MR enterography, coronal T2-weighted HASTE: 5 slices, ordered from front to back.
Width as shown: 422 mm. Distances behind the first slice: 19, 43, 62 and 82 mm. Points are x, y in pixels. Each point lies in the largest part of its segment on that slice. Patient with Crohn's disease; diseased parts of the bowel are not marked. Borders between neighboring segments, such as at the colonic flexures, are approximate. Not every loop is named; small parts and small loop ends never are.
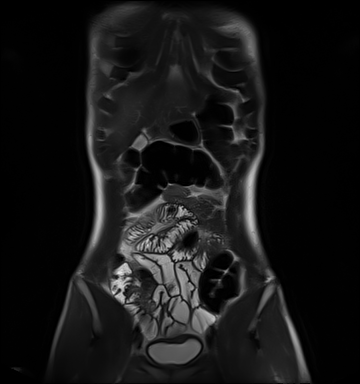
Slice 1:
Stomach (185, 131), small intestine (jejunum and ileum) (163, 258), cecum (118, 281), transverse colon (160, 164), sigmoid colon (221, 282).
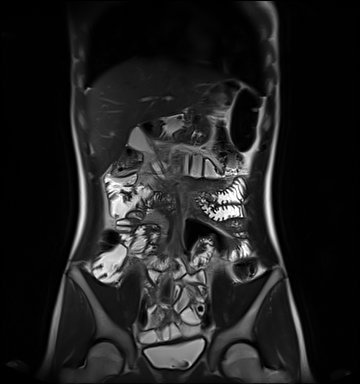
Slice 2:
Stomach (192, 128), small intestine (jejunum and ileum) (233, 197), cecum (112, 276), ascending colon (114, 254), transverse colon (123, 194), descending colon (245, 112), sigmoid colon (194, 228).
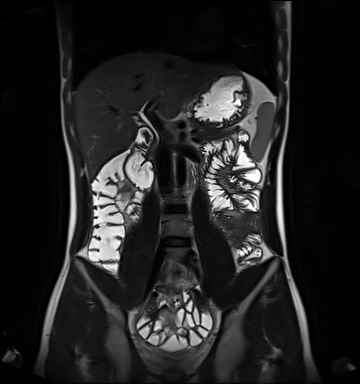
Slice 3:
Stomach (225, 103), duodenum (140, 172), small intestine (jejunum and ileum) (255, 177), cecum (111, 265), ascending colon (108, 231), transverse colon (124, 198), descending colon (243, 137), sigmoid colon (253, 258), rectum (171, 374).
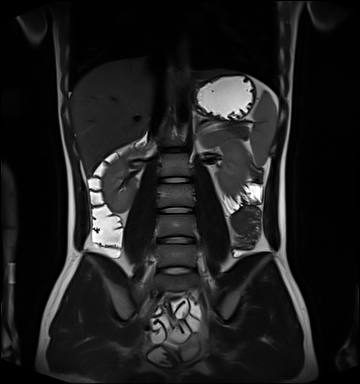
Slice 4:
Stomach (231, 97), duodenum (142, 142), small intestine (jejunum and ileum) (179, 314), ascending colon (107, 233), descending colon (257, 173), sigmoid colon (167, 305), rectum (161, 356).
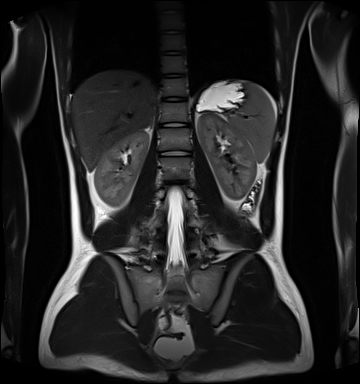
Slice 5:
Stomach (220, 97), small intestine (jejunum and ileum) (164, 321), descending colon (248, 207), sigmoid colon (179, 323), rectum (174, 347).
Summary: stomach (slices 1, 2, 3, 4 and 5); duodenum (slices 3 and 4); small intestine (jejunum and ileum) (slices 1, 2, 3, 4 and 5); cecum (slices 1, 2 and 3); ascending colon (slices 2, 3 and 4); transverse colon (slices 1, 2 and 3); descending colon (slices 2, 3, 4 and 5); sigmoid colon (slices 1, 2, 3, 4 and 5); rectum (slices 3, 4 and 5).